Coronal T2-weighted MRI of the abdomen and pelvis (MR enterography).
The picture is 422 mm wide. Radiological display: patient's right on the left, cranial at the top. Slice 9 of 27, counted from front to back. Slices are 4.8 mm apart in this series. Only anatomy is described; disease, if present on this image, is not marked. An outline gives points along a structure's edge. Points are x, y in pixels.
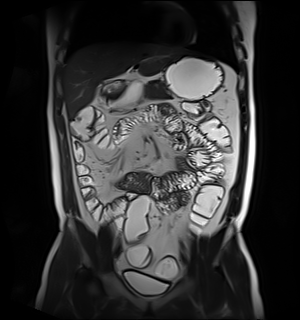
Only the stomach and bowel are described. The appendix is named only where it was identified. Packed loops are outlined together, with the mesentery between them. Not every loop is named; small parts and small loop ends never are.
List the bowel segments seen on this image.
The slice passes through the stomach on both sides of the midline, the duodenum to the right of the midline, the small intestine (jejunum and ileum) on both sides of the midline, the ascending colon to the right of the midline, the transverse colon on both sides of the midline, the descending colon to the left of the midline and the sigmoid colon on both sides of the midline.
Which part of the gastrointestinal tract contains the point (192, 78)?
Stomach.
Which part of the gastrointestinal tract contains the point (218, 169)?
Small intestine (jejunum and ileum).
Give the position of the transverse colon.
Outline (88, 106) (93, 106) (97, 108) (104, 115) (105, 119) (103, 124) (107, 128) (112, 141) (116, 145) (113, 149) (100, 148) (92, 141) (94, 138) (93, 137) (94, 138) (97, 134) (97, 130) (93, 127) (87, 126) (77, 120) (74, 120) (75, 116) (79, 114) (83, 108); outline (204, 99) (208, 100) (211, 103) (211, 111) (213, 114) (199, 122) (189, 118) (187, 114) (180, 106) (180, 103) (184, 100) (194, 102).
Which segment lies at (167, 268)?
Sigmoid colon.
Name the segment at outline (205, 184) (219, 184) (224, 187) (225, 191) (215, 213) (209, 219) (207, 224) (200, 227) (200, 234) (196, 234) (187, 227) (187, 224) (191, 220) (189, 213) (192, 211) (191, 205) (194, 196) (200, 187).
Descending colon.